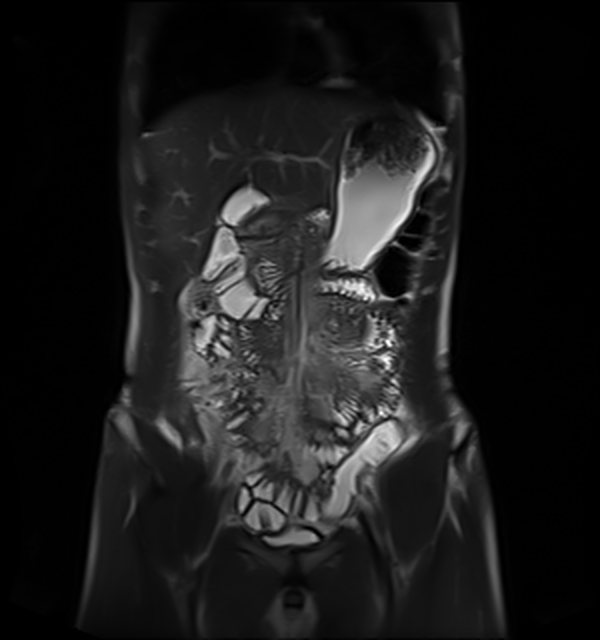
MR enterography, coronal T2-weighted HASTE.
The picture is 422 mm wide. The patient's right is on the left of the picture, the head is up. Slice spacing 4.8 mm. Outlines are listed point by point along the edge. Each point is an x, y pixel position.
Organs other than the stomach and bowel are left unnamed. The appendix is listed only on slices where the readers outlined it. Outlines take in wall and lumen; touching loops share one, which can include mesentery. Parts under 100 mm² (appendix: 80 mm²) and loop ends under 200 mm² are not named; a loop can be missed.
Seen on this image: the stomach to the left of the midline, the duodenum, the small intestine on both sides of the midline, the ascending colon to the right of the midline, the transverse colon on both sides of the midline and the sigmoid colon to the left of the midline.
The stomach is seen at outline (364, 116) (419, 124) (433, 138) (439, 157) (433, 173) (419, 192) (413, 215) (375, 265) (361, 275) (326, 273) (320, 269) (318, 258) (332, 229) (336, 162) (344, 132) (352, 122).
Duodenum, 2 separate parts: outline (246, 182) (259, 186) (269, 196) (269, 201) (250, 213) (239, 225) (224, 225) (218, 217) (220, 202) (228, 192); outline (318, 208) (327, 208) (331, 212) (331, 229) (324, 231) (319, 237) (304, 235) (301, 238) (301, 267) (293, 275) (288, 275) (280, 267) (284, 244) (292, 230).
Small intestine, 2 separate parts: outline (260, 258) (277, 260) (288, 276) (295, 276) (295, 289) (289, 309) (281, 320) (281, 357) (273, 362) (273, 373) (262, 375) (253, 386) (255, 395) (263, 398) (265, 405) (251, 424) (251, 437) (258, 442) (275, 440) (277, 459) (281, 460) (287, 454) (291, 464) (289, 469) (296, 478) (309, 482) (316, 475) (316, 464) (304, 457) (304, 448) (312, 433) (306, 423) (306, 414) (326, 420) (330, 417) (336, 382) (346, 369) (344, 354) (363, 356) (364, 352) (385, 352) (399, 346) (399, 371) (403, 382) (401, 401) (395, 413) (374, 423) (333, 470) (329, 487) (317, 504) (317, 519) (290, 519) (277, 533) (248, 529) (234, 511) (234, 496) (242, 476) (234, 467) (232, 446) (218, 414) (211, 409) (199, 414) (199, 425) (205, 434) (203, 451) (184, 451) (178, 430) (168, 423) (168, 398) (174, 392) (185, 392) (186, 388) (195, 386) (205, 400) (212, 393) (212, 374) (221, 372) (230, 363) (222, 361) (217, 367) (208, 367) (206, 360) (196, 353) (192, 334) (198, 333) (202, 320) (208, 316) (223, 316) (230, 322) (241, 322) (257, 320) (262, 315) (268, 298) (258, 291) (260, 286) (254, 277) (254, 262), minus the area inside outline (360, 374) (367, 374) (368, 376) (373, 376) (375, 379) (370, 381) (367, 385) (362, 385) (358, 379); outline (320, 272) (363, 274) (371, 278) (377, 290) (377, 303) (365, 312) (365, 327) (355, 341) (344, 341) (328, 329) (330, 298) (318, 295) (314, 287).
The ascending colon is seen at outline (198, 274) (209, 282) (213, 309) (201, 318) (201, 327) (197, 333) (192, 333) (188, 327) (190, 314) (186, 309) (186, 302).
Transverse colon, 2 separate parts: outline (218, 224) (235, 230) (241, 249) (249, 260) (249, 277) (257, 291) (267, 298) (257, 319) (236, 321) (214, 309) (210, 282) (202, 277) (200, 270); outline (420, 208) (429, 212) (431, 223) (423, 247) (411, 254) (413, 273) (407, 303) (401, 311) (396, 311) (391, 316) (391, 335) (376, 339) (378, 312) (374, 306) (382, 298) (376, 289) (372, 270).
Sigmoid colon: outline (390, 416) (403, 422) (405, 439) (383, 463) (359, 476) (359, 489) (349, 513) (335, 523) (324, 523) (318, 506) (330, 489) (334, 470) (356, 449) (374, 424).